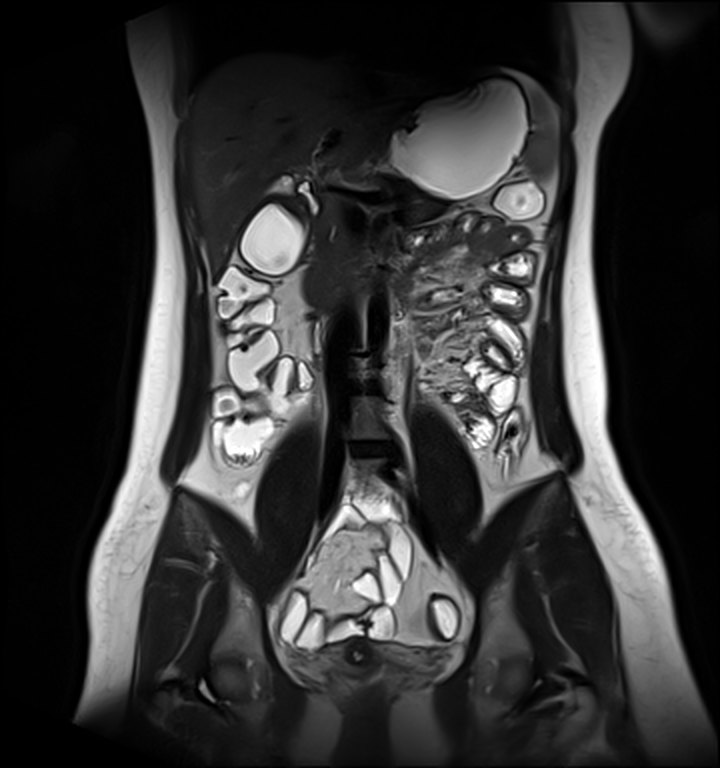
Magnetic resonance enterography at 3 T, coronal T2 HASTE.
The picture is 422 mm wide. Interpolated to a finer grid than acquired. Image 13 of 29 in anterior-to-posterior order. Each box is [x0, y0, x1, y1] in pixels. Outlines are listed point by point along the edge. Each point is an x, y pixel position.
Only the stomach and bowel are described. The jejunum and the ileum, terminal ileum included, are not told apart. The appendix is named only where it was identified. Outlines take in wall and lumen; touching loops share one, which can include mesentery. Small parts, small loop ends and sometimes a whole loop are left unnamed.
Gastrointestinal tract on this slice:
- Stomach: box [238, 196, 311, 277]; box [382, 74, 531, 201]
- Duodenum: outline 302,176 309,176 315,182 321,198 321,213 313,219 290,197 294,182; box [310, 314, 329, 357]; outline 426,224 435,225 413,272 413,287 407,294 409,309 403,317 396,319 394,308 398,298 390,285 386,260 396,249 400,232
- Jejunum/ileum: outline 358,490 391,496 413,544 411,573 393,606 397,631 393,639 383,643 356,637 313,653 286,645 278,635 278,620 292,588 303,588 309,596 309,605 323,610 330,618 357,614 368,605 352,591 350,584 362,570 376,565 374,548 380,545 378,530 375,527 342,529 323,549 314,549 322,526 330,521 346,498; outline 460,210 479,210 499,216 512,226 527,228 531,232 531,249 537,254 537,273 527,288 531,305 521,324 527,338 527,361 519,378 519,407 512,407 503,418 497,443 479,451 472,449 460,433 456,410 442,399 440,392 446,384 462,377 460,360 476,349 480,322 470,319 457,329 444,331 433,340 425,357 416,347 418,320 441,316 454,306 473,306 478,288 488,279 479,265 466,261 465,247 456,247 435,261 422,263 436,222 451,218
- Ascending colon: box [208, 382, 275, 469]
- Transverse colon: outline 230,264 271,282 271,295 277,304 271,327 279,338 281,353 307,362 313,372 313,387 307,397 294,399 279,417 270,417 259,395 240,391 226,375 226,338 230,328 216,315 216,282
- Descending colon: box [490, 178, 547, 221]; box [494, 408, 527, 481]
- Sigmoid colon: box [424, 592, 461, 641]